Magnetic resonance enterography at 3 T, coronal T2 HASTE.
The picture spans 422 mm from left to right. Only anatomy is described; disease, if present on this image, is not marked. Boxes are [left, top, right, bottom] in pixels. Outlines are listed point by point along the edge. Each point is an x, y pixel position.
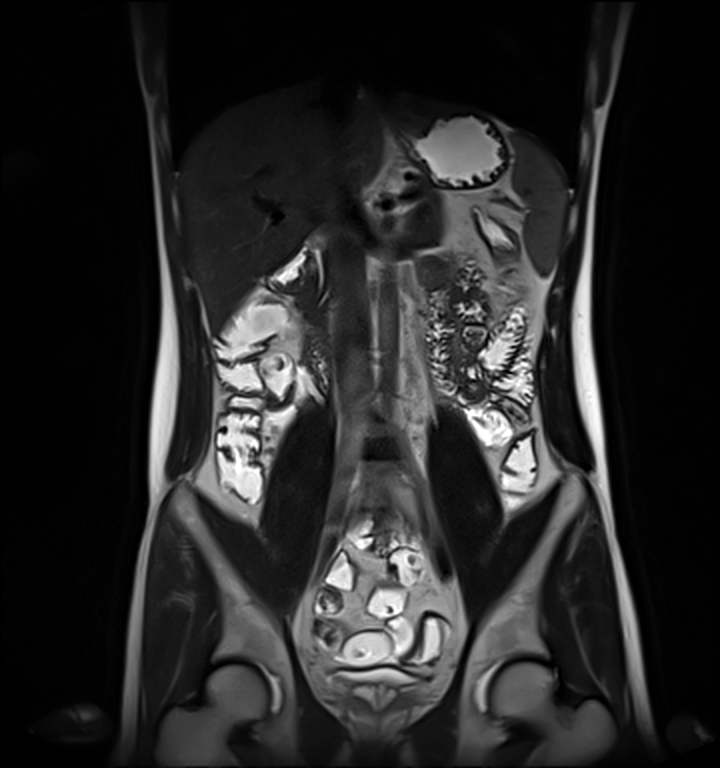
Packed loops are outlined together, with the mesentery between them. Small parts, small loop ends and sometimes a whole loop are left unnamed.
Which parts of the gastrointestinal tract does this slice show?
This slice shows the stomach on the left side, the duodenum on the right side, the small intestine on both sides, the ascending colon on the right side, the descending colon on the left side and the sigmoid colon.
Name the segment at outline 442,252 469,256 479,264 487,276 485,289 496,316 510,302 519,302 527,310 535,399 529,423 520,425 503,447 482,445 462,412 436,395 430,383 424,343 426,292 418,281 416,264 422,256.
Small intestine.
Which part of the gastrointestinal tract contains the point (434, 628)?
Sigmoid colon.
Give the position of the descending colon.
Outline 474,208 503,222 517,234 519,269 513,279 504,277 478,235 472,215; outline 532,428 535,430 535,453 539,465 537,481 526,497 523,491 502,487 500,464 514,438.
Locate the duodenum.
Outline 302,244 307,244 313,254 303,279 289,293 268,289 264,285 266,274 285,262; box [302, 322, 329, 387].